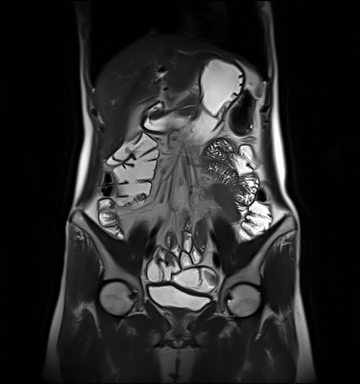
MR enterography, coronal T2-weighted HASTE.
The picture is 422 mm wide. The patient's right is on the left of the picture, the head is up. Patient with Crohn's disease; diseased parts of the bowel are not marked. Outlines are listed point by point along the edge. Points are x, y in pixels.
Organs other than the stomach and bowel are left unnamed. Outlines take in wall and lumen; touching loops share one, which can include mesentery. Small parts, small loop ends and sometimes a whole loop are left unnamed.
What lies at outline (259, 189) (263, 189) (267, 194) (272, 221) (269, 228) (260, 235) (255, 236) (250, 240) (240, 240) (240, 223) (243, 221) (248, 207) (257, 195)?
Descending colon.
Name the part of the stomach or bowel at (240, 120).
Transverse colon.
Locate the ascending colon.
Outline (103, 162) (105, 162) (111, 168) (111, 172) (117, 183) (121, 196) (117, 197) (113, 194) (108, 198) (102, 193) (99, 193) (99, 184) (104, 170) (102, 166).
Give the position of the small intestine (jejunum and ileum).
Outline (106, 198) (110, 198) (114, 202) (112, 212) (116, 214) (119, 218) (119, 225) (124, 232) (124, 238) (122, 240) (115, 238) (106, 231) (98, 220) (97, 202) (100, 199); outline (188, 221) (191, 224) (193, 232) (200, 221) (202, 221) (206, 230) (207, 238) (202, 260) (196, 265) (181, 270) (174, 276) (173, 281) (149, 281) (145, 274) (145, 267) (152, 257) (155, 248) (159, 245) (166, 247) (165, 236) (168, 231) (171, 231) (175, 235) (177, 243) (180, 245) (181, 233) (185, 223); outline (219, 137) (229, 138) (238, 146) (233, 158) (233, 164) (238, 175) (244, 176) (255, 172) (259, 178) (259, 188) (256, 195) (248, 205) (246, 213) (241, 217) (238, 215) (232, 194) (216, 190) (213, 187) (215, 181) (203, 171) (201, 166) (201, 153) (204, 147).
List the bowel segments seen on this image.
The slice passes through the stomach on both sides of the midline, the duodenum to the right of the midline, the small intestine (jejunum and ileum) on both sides of the midline, the ascending colon to the right of the midline, the transverse colon on both sides of the midline, the descending colon to the left of the midline and the sigmoid colon.